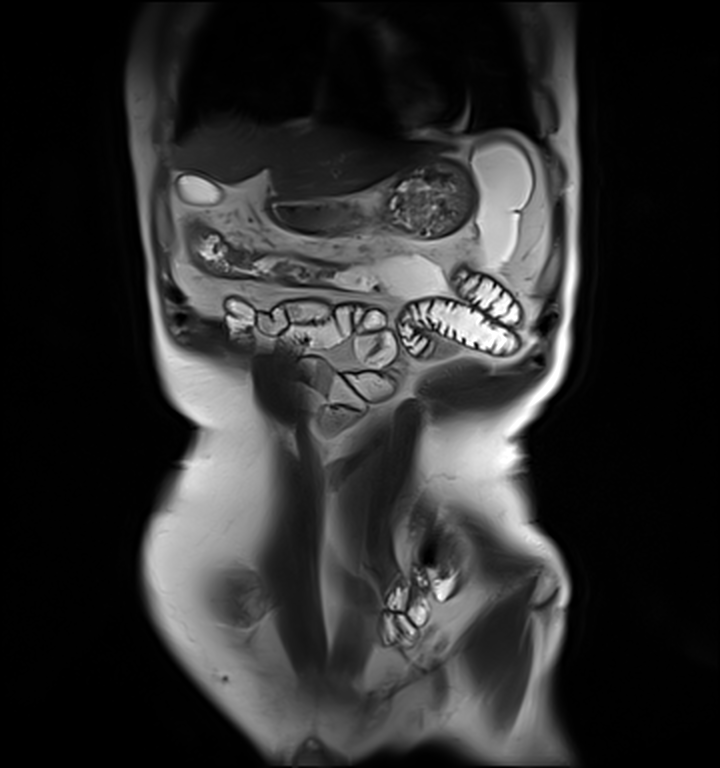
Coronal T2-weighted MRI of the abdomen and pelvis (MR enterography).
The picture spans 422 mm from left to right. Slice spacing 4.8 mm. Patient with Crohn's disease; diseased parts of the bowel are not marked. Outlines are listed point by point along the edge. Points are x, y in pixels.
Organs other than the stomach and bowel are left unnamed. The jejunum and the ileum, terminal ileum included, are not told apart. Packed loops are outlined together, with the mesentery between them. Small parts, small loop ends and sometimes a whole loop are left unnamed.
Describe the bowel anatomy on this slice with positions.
The stomach lies at outline 422,158 455,158 473,176 475,205 467,221 451,235 418,239 387,229 366,229 337,239 308,237 278,229 264,213 266,204 262,202 266,198 291,198 345,204 354,210 361,208 362,218 373,216 396,176.
The small intestine (jejunum and ileum) appears in 3 parts: outline 460,264 469,266 476,274 483,272 497,278 521,302 521,319 509,328 523,338 519,351 498,357 436,331 427,335 436,346 449,344 451,353 447,357 418,359 404,349 398,335 399,355 385,370 395,378 393,395 379,405 370,405 359,419 333,435 324,435 318,425 318,412 328,405 328,398 296,367 302,354 286,349 279,337 268,337 255,327 249,333 232,331 222,307 228,294 243,296 264,312 286,298 323,296 330,304 357,300 364,306 381,308 387,327 395,334 396,314 406,302 441,296 468,305 468,296 462,295 452,281, minus the area inside outline 484,316 487,316 492,322 495,322 496,324 501,324 501,325 490,325 490,322 487,319 484,319 and outline 350,336 355,336 355,357 367,369 338,371 332,369 325,355 320,357 310,351 310,348 335,348; outline 388,500 391,507 387,531 393,532 393,557 401,583 405,586 412,577 408,566 415,562 425,570 427,583 431,586 425,598 429,604 429,621 417,632 415,643 407,651 395,647 384,649 378,637 384,596 382,576 370,555 370,514 378,502 383,510; outline 412,398 421,402 421,421 415,430 411,451 400,455 398,438 404,437 404,428 396,429 396,410 402,402.
The transverse colon lies in 2 separate regions: outline 194,216 223,234 230,244 250,252 254,248 291,250 344,264 385,260 388,256 427,256 441,266 459,299 441,295 398,299 385,289 338,291 333,287 288,287 279,281 214,279 190,263 184,224; outline 490,134 511,136 521,142 531,156 537,180 533,197 521,214 519,241 505,265 486,259 486,250 474,231 476,194 468,150 476,140.
Sigmoid colon: outline 430,518 435,520 445,540 445,559 457,572 457,585 443,601 436,599 434,586 428,583 428,568 422,567 418,561 418,548 422,545.